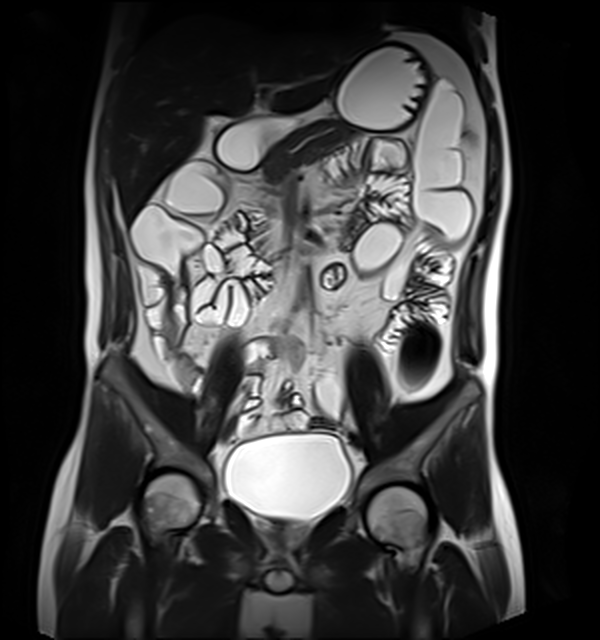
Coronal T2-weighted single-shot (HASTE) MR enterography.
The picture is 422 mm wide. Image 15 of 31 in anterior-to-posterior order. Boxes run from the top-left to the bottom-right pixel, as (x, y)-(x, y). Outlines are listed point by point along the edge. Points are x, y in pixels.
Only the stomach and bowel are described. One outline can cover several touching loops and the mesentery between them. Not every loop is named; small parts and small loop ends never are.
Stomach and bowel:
- Stomach: box (212, 114)-(299, 175); box (332, 40)-(433, 133)
- Small intestine: outline (240, 202) (269, 206) (273, 214) (275, 223) (271, 243) (261, 257) (275, 270) (275, 289) (237, 329) (222, 331) (219, 327) (192, 325) (187, 330) (179, 342) (179, 351) (200, 366) (213, 368) (213, 373) (207, 395) (201, 399) (193, 391) (182, 395) (170, 383) (150, 351) (142, 325) (142, 310) (159, 304) (174, 285) (174, 278) (186, 266) (187, 277) (192, 282) (204, 275) (202, 258) (198, 254) (210, 243) (220, 218); box (216, 372)-(263, 441); box (242, 334)-(303, 369); outline (288, 378) (297, 386) (297, 395) (309, 412) (309, 427) (301, 433) (274, 431) (270, 427) (272, 414) (292, 411) (289, 405) (282, 407) (278, 401); box (314, 134)-(413, 247); outline (422, 230) (438, 246) (455, 252) (455, 275) (445, 290) (451, 302) (451, 317) (441, 331) (434, 331) (421, 321) (412, 323) (399, 346) (397, 359) (386, 361) (370, 349) (370, 338) (378, 331) (380, 322) (394, 302) (406, 295) (402, 276) (418, 253) (416, 236)
- Cecum: outline (136, 262) (149, 264) (152, 268) (163, 268) (173, 274) (173, 285) (167, 295) (151, 307) (142, 303) (140, 288) (134, 277)
- Ascending colon: outline (198, 156) (213, 158) (227, 172) (231, 197) (223, 215) (215, 222) (209, 243) (192, 255) (185, 269) (174, 277) (169, 269) (152, 267) (132, 255) (128, 230) (152, 190) (184, 160) (195, 160)
- Transverse colon: outline (440, 76) (445, 76) (457, 87) (453, 91) (440, 93) (435, 99) (426, 101) (428, 94) (432, 91) (432, 86)
- Descending colon: box (410, 92)-(475, 249)
- Sigmoid colon: box (312, 336)-(351, 425); box (320, 262)-(347, 291); outline (378, 220) (401, 222) (408, 228) (417, 224) (423, 228) (415, 236) (417, 253) (401, 276) (401, 287) (405, 290) (403, 297) (393, 303) (382, 299) (382, 280) (377, 275) (360, 279) (348, 263) (358, 236); box (396, 322)-(445, 393)